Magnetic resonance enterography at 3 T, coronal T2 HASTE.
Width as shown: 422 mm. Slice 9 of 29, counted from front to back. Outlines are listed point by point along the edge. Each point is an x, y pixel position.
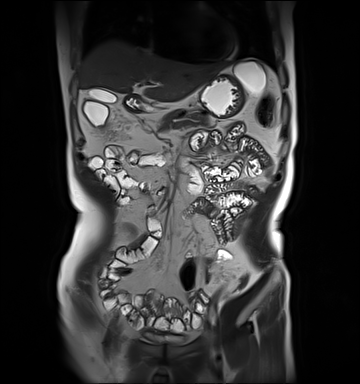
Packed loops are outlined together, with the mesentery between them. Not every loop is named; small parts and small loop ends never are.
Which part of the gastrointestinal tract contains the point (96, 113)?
Transverse colon.
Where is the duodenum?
Outline (197, 128) (208, 129) (210, 135) (204, 146) (196, 151) (193, 151) (188, 145) (188, 140) (190, 134).
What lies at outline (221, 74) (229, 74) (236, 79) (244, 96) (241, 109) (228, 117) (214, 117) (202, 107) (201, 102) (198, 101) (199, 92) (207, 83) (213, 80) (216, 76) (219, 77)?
Stomach.
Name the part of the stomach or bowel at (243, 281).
Sigmoid colon.
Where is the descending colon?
Outline (246, 59) (257, 60) (263, 66) (263, 69) (257, 74) (240, 81) (232, 75) (232, 66) (235, 62); outline (266, 92) (270, 93) (274, 97) (275, 102) (275, 121) (267, 128) (259, 125) (255, 119) (254, 113) (254, 109) (259, 102) (259, 99).
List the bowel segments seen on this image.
The slice passes through the stomach on both sides of the midline, the duodenum, the jejunum/ileum on both sides of the midline, the transverse colon on both sides of the midline, the descending colon on the patient's left and the sigmoid colon.